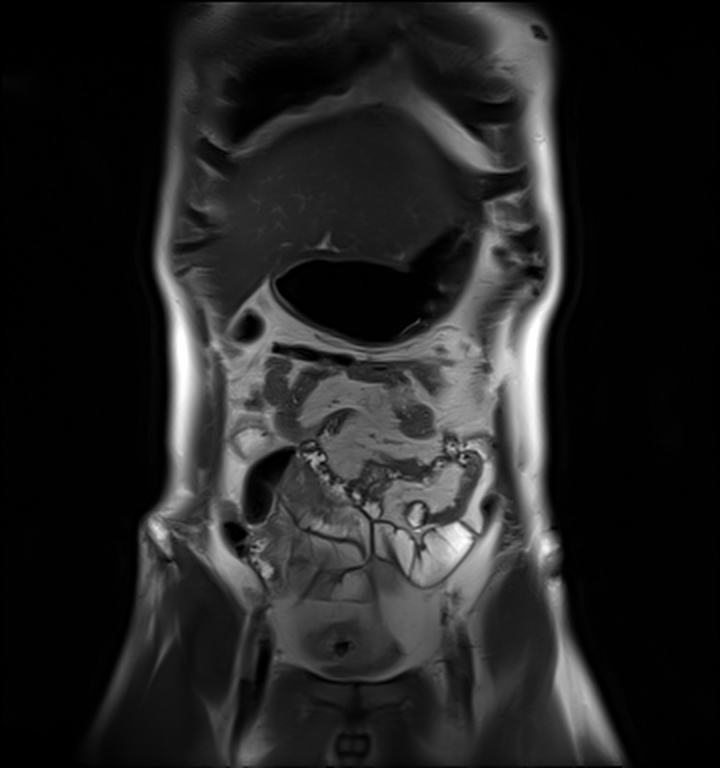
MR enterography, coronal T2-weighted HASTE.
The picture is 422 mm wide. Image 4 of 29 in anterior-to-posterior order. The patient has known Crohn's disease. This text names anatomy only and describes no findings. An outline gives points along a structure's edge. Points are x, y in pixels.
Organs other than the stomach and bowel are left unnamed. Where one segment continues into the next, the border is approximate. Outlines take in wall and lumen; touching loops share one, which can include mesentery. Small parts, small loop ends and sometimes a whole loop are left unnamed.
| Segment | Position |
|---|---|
| stomach | outline 470,214 479,216 481,225 471,275 463,291 449,313 403,341 364,347 324,333 290,315 270,291 274,274 320,252 403,266 438,232 |
| small bowel | outline 272,354 291,360 290,382 304,368 331,374 313,388 301,406 299,421 306,428 315,428 334,410 353,410 335,435 321,438 331,469 344,480 353,480 368,460 380,456 429,462 442,451 444,430 458,436 476,432 489,436 489,457 463,514 479,537 443,583 422,589 402,579 395,591 380,591 377,599 369,603 324,601 300,597 291,591 276,595 236,555 250,529 242,517 242,480 248,464 232,449 230,434 240,418 255,416 273,434 276,446 292,443 276,431 276,410 271,405 261,411 248,411 242,405 244,398 264,383 264,362, excluding the area inside outline 452,466 459,470 459,479 453,499 445,507 432,511 421,499 404,503 401,513 407,527 384,517 384,494 394,482 411,482 427,488 and outline 288,478 302,488 311,484 317,490 315,501 299,515 284,505 278,491 278,486; outline 338,622 351,622 357,626 361,647 349,657 320,659 312,655 304,645 304,638 310,632; outline 408,402 419,402 433,410 435,433 431,437 412,439 400,431 394,408 |
| cecum | outline 224,502 235,506 239,519 247,528 245,541 237,553 232,553 224,545 218,533 220,504 |
| transverse colon | outline 244,310 261,314 265,329 253,343 240,345 230,339 230,330; outline 274,340 328,352 343,352 358,360 449,358 455,367 445,374 443,391 430,395 415,379 401,387 384,387 379,383 356,383 341,373 324,373 308,367 305,361 270,353 268,346 |
| descending colon | outline 488,490 495,490 501,501 493,523 480,535 480,500 |